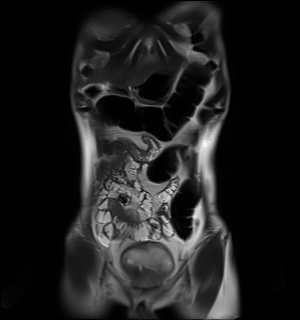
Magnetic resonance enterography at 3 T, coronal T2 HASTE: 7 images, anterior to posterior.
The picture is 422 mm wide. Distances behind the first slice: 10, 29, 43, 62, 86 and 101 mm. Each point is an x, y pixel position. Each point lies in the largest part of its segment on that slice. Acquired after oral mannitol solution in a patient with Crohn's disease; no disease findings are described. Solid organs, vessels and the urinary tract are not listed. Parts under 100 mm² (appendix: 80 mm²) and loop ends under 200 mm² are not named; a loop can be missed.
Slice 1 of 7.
Stomach (155, 90), small bowel (168, 197), transverse colon (163, 123), descending colon (206, 113), sigmoid colon (182, 205).
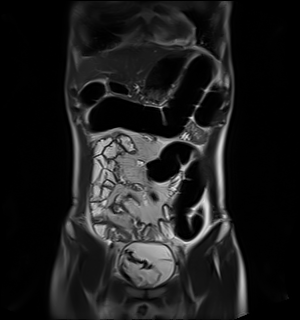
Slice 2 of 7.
Stomach (158, 87), small bowel (99, 167), transverse colon (107, 112), descending colon (205, 116), sigmoid colon (177, 153).
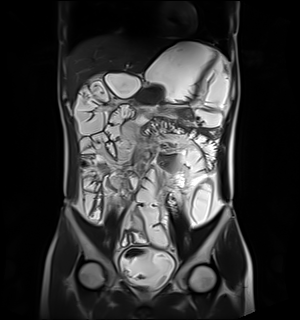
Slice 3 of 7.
Stomach (179, 69), small bowel (97, 213), ascending colon (97, 87), transverse colon (91, 116), descending colon (210, 114), sigmoid colon (148, 209).
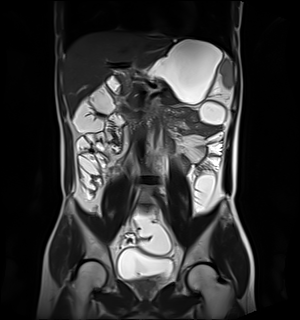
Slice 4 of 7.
Stomach (189, 67), duodenum (165, 111), small bowel (215, 162), cecum (89, 189), ascending colon (103, 103), transverse colon (84, 120), descending colon (204, 185), sigmoid colon (153, 240).
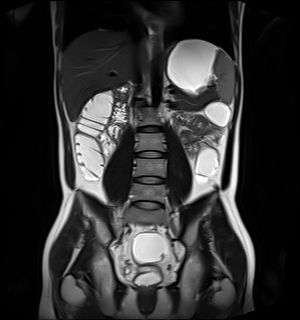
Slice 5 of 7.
Stomach (189, 66), duodenum (120, 116), small bowel (209, 137), ascending colon (93, 118), descending colon (207, 161), sigmoid colon (153, 245), rectum (149, 274).
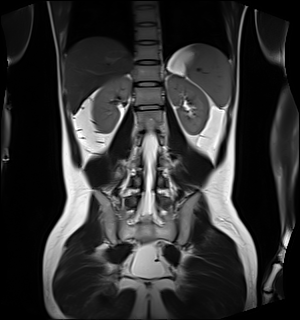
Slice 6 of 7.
Stomach (177, 64), ascending colon (93, 141), descending colon (208, 139), rectum (145, 264).
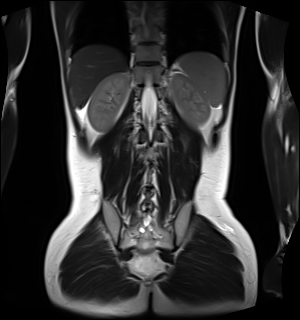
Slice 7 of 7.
Rectum (145, 264).
In order along the tract: stomach on slices 1, 2, 3, 4, 5 and 6; duodenum on slices 4 and 5; small bowel on slices 1, 2, 3, 4 and 5; cecum on slice 4; ascending colon on slices 3, 4, 5 and 6; transverse colon on slices 1, 2, 3 and 4; descending colon on slices 1, 2, 3, 4, 5 and 6; sigmoid colon on slices 1, 2, 3, 4 and 5; rectum on slices 5, 6 and 7.